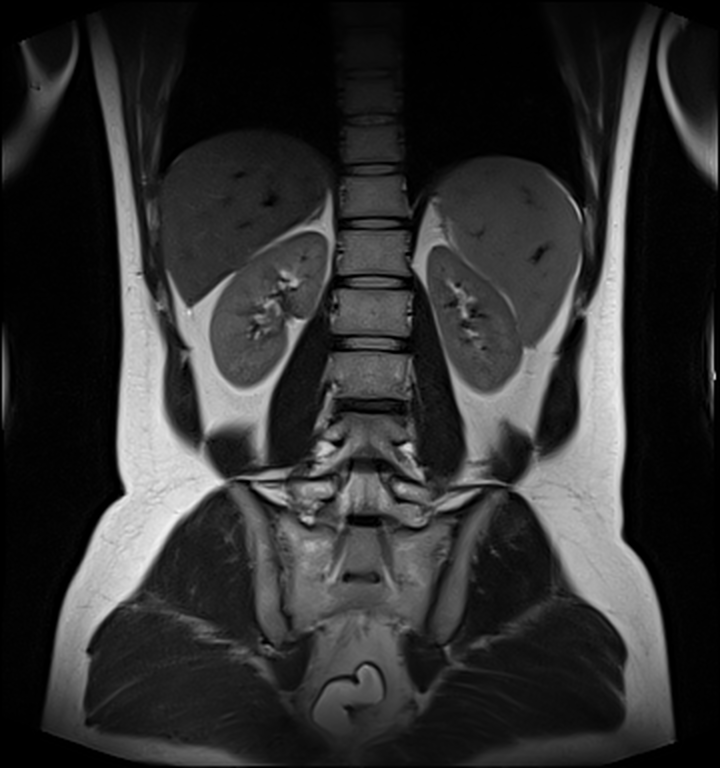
Coronal T2-weighted single-shot (HASTE) MR enterography.
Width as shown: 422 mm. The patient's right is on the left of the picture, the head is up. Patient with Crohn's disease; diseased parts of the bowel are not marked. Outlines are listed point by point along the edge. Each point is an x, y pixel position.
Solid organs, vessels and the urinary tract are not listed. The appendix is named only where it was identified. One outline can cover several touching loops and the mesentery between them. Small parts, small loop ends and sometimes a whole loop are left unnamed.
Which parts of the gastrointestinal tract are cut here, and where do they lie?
The rectum occupies outline (366, 660) (381, 668) (385, 676) (385, 697) (381, 703) (361, 712) (359, 727) (351, 737) (332, 737) (310, 719) (314, 698) (332, 676) (351, 674) (360, 662).